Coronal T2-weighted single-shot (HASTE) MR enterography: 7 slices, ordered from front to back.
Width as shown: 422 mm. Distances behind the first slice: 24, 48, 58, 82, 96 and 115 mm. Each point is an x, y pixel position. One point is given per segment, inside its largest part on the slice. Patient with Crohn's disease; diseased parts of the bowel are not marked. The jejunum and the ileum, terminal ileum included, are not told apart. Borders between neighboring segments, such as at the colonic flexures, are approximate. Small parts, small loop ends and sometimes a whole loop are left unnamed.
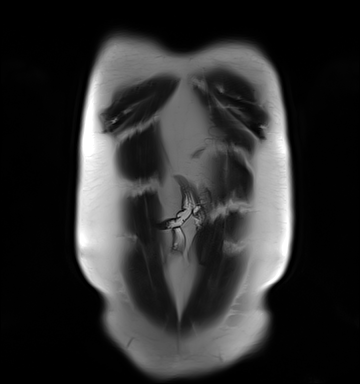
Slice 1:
Small intestine (179, 221).
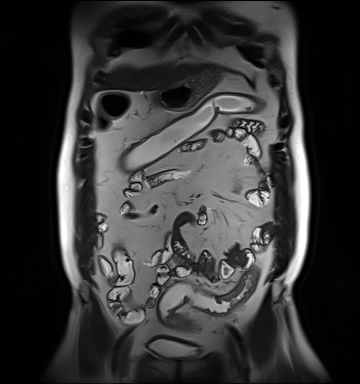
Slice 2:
Stomach (181, 96), small intestine (256, 232), transverse colon (157, 145), sigmoid colon (175, 297).
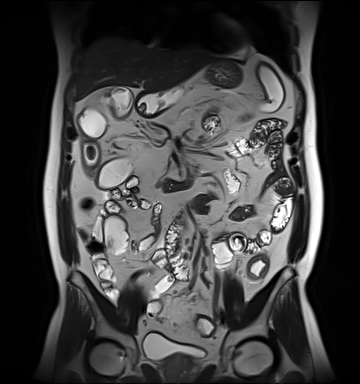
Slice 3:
Stomach (149, 104), duodenum (168, 185), small intestine (164, 281), cecum (94, 247), ascending colon (121, 101), transverse colon (93, 124), sigmoid colon (257, 268).
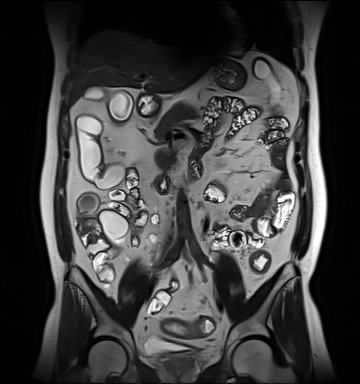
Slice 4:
Stomach (229, 74), duodenum (195, 166), small intestine (285, 208), cecum (91, 236), ascending colon (119, 106), transverse colon (88, 129), sigmoid colon (203, 326).
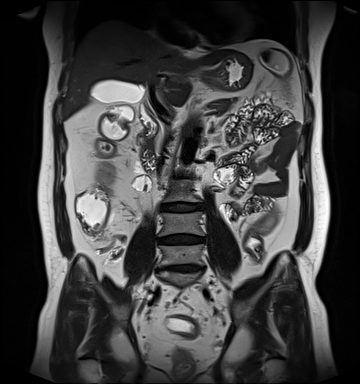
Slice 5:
Stomach (236, 72), duodenum (148, 159), small intestine (223, 173), appendix (122, 238), cecum (95, 235), ascending colon (92, 207), transverse colon (273, 55), descending colon (252, 241), sigmoid colon (176, 324), rectum (184, 366).
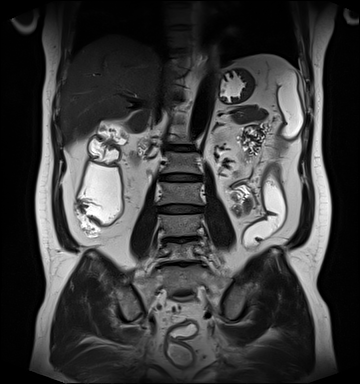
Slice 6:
Stomach (236, 85), duodenum (142, 144), small intestine (252, 143), ascending colon (100, 202), descending colon (273, 198), rectum (181, 355).
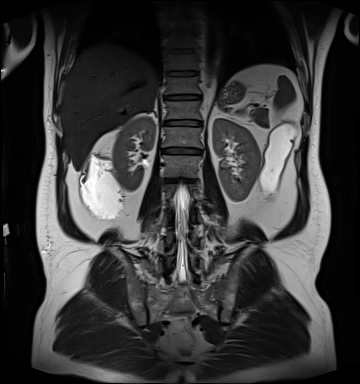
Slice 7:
Stomach (233, 91), ascending colon (101, 193), descending colon (281, 139).
Summary: stomach (slices 2, 3, 4, 5, 6 and 7); duodenum (slices 3, 4, 5 and 6); small intestine (slices 1, 2, 3, 4, 5 and 6); appendix (slice 5); cecum (slices 3, 4 and 5); ascending colon (slices 3, 4, 5, 6 and 7); transverse colon (slices 2, 3, 4 and 5); descending colon (slices 5, 6 and 7); sigmoid colon (slices 2, 3, 4 and 5); rectum (slices 5 and 6).